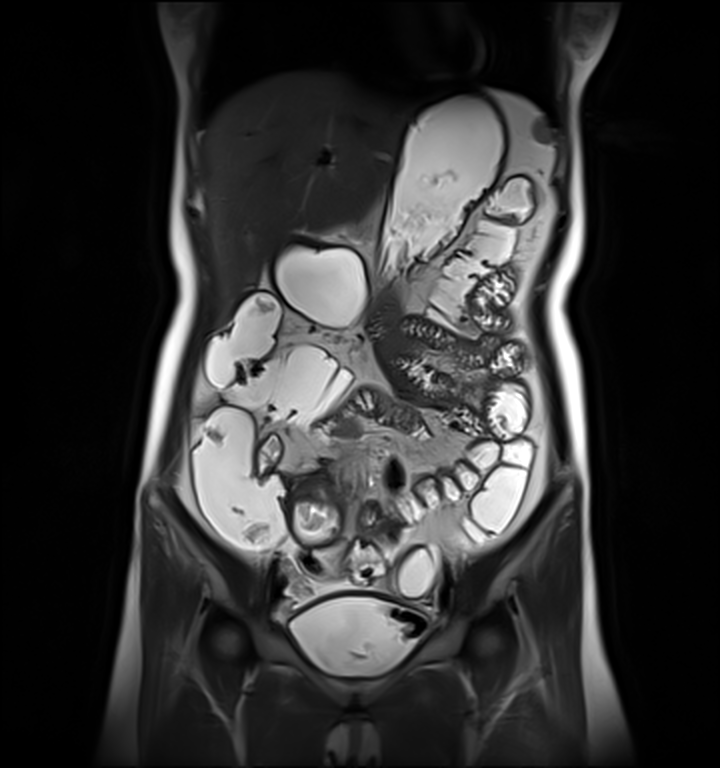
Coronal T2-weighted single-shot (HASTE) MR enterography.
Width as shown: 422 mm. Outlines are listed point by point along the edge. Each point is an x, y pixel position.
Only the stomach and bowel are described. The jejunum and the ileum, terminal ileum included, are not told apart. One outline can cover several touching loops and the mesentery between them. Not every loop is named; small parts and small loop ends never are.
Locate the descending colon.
Outline (522, 436) (531, 438) (535, 444) (535, 461) (531, 471) (510, 465) (502, 459) (502, 448).
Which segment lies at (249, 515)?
Cecum.
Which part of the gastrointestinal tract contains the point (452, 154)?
Stomach.
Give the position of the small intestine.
Outline (276, 430) (285, 442) (283, 459) (256, 479) (252, 475) (256, 446) (270, 432) (277, 434); outline (508, 264) (519, 272) (519, 287) (511, 302) (513, 331) (509, 337) (521, 340) (527, 348) (529, 363) (521, 377) (533, 402) (533, 413) (523, 433) (499, 450) (499, 461) (481, 478) (475, 491) (421, 520) (423, 529) (415, 547) (407, 557) (390, 565) (383, 577) (367, 585) (352, 585) (345, 577) (318, 583) (300, 573) (296, 556) (302, 546) (288, 531) (284, 513) (284, 498) (290, 489) (284, 479) (286, 470) (295, 470) (302, 476) (318, 470) (331, 474) (333, 491) (347, 504) (347, 523) (341, 533) (351, 540) (356, 535) (358, 508) (364, 500) (377, 498) (382, 504) (389, 504) (405, 496) (418, 474) (451, 466) (472, 439) (465, 433) (444, 429) (433, 409) (420, 407) (433, 432) (425, 443) (393, 427) (378, 427) (363, 439) (334, 437) (327, 445) (314, 441) (308, 433) (310, 426) (327, 416) (354, 386) (369, 384) (390, 391) (364, 331) (370, 306) (384, 288) (397, 288) (401, 292) (397, 305) (402, 312) (425, 312) (440, 326) (473, 338) (480, 326) (466, 315) (470, 296) (488, 274).
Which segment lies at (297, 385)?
Transverse colon.
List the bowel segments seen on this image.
The slice passes through the stomach on both sides, the small intestine on both sides, the cecum on the right side, the ascending colon on the right side, the transverse colon on both sides, the descending colon on the left side and the sigmoid colon.